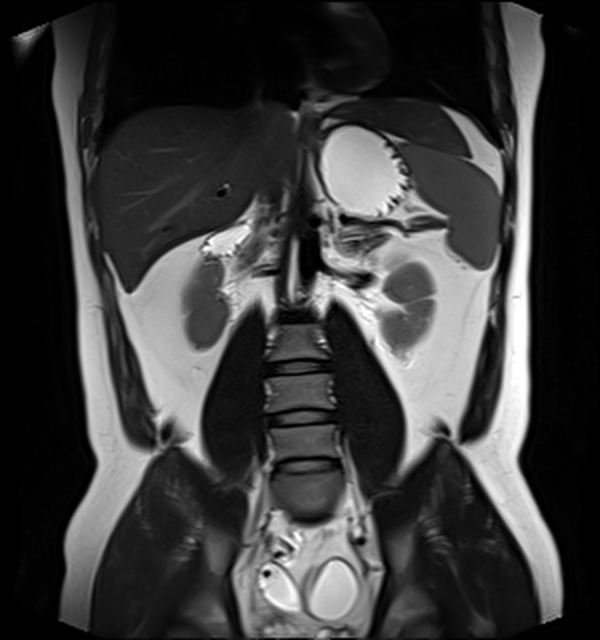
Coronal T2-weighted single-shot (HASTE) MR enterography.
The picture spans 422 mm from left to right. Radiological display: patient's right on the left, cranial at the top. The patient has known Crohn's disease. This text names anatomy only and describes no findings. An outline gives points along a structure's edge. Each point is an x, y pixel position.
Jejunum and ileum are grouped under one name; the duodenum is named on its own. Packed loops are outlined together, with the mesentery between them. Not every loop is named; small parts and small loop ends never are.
Seen on this image: the stomach, the duodenum to the right of the midline, the jejunum/ileum and the rectum.
Stomach and bowel:
- Stomach: outline 342,122 363,124 381,132 395,144 409,168 411,189 405,199 383,217 358,219 346,215 326,197 318,181 314,169 316,146 326,128
- Duodenum: outline 246,218 253,222 253,233 229,264 239,280 241,301 237,305 230,305 218,291 228,266 219,261 204,259 198,248 212,232
- Jejunum/ileum: outline 290,530 299,530 303,534 301,549 289,568 299,594 299,609 293,613 272,607 264,599 256,581 260,566 270,557 268,542
- Rectum: outline 328,556 343,556 351,562 361,582 361,597 345,617 318,621 310,619 302,607 300,584 306,572